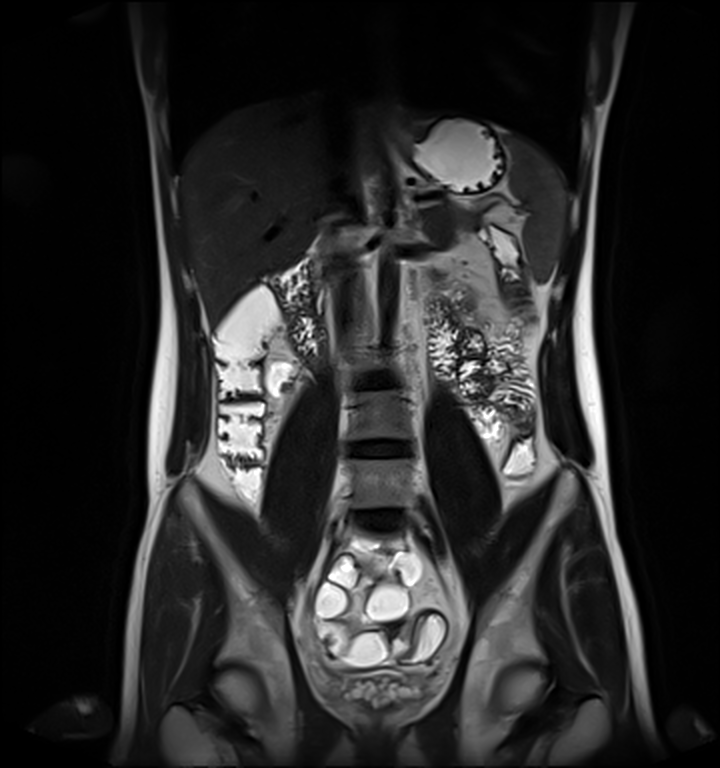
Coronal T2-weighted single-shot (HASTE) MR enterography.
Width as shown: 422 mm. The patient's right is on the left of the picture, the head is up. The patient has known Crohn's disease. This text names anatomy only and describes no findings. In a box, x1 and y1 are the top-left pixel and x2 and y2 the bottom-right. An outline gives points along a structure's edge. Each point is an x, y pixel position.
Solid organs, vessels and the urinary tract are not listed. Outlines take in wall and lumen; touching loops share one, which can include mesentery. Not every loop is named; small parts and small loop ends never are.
Seen on this image: the stomach, the duodenum to the right of the midline, the small intestine on both sides of the midline, the ascending colon to the right of the midline, the descending colon to the left of the midline and the sigmoid colon.
The stomach occupies box x1=406 y1=116 x2=505 y2=195.
The duodenum occupies outline 302,254 309,254 313,260 311,277 323,298 323,319 329,332 327,349 315,363 304,363 292,351 282,308 266,285 268,276 281,272.
Small intestine, 3 separate parts: box x1=264 y1=360 x2=295 y2=399; outline 398,548 415,552 423,571 419,581 409,588 409,611 399,618 405,620 405,627 387,648 389,659 373,669 354,669 332,659 314,633 312,598 316,586 342,552 351,552 361,568 361,579 349,592 351,601 343,619 356,630 371,628 372,624 364,621 368,584 386,573 390,554, not counting the area inside outline 394,620 399,620 399,621 396,621 395,623 392,623 391,625 388,625 385,628 387,630 387,635 386,635 384,633 384,630 382,629 382,624 385,624 386,622 393,622; box x1=426 y1=284 x2=535 y2=441.
The ascending colon occupies box x1=210 y1=284 x2=283 y2=501.
The descending colon appears in 2 parts: outline 486,222 509,230 519,242 533,311 537,316 533,323 526,323 519,311 508,307 498,291 494,260 486,244 478,237 478,228; outline 530,408 535,410 537,463 525,483 510,485 502,473 502,460 516,433 516,426 524,421.
The sigmoid colon occupies box x1=388 y1=608 x2=449 y2=665.